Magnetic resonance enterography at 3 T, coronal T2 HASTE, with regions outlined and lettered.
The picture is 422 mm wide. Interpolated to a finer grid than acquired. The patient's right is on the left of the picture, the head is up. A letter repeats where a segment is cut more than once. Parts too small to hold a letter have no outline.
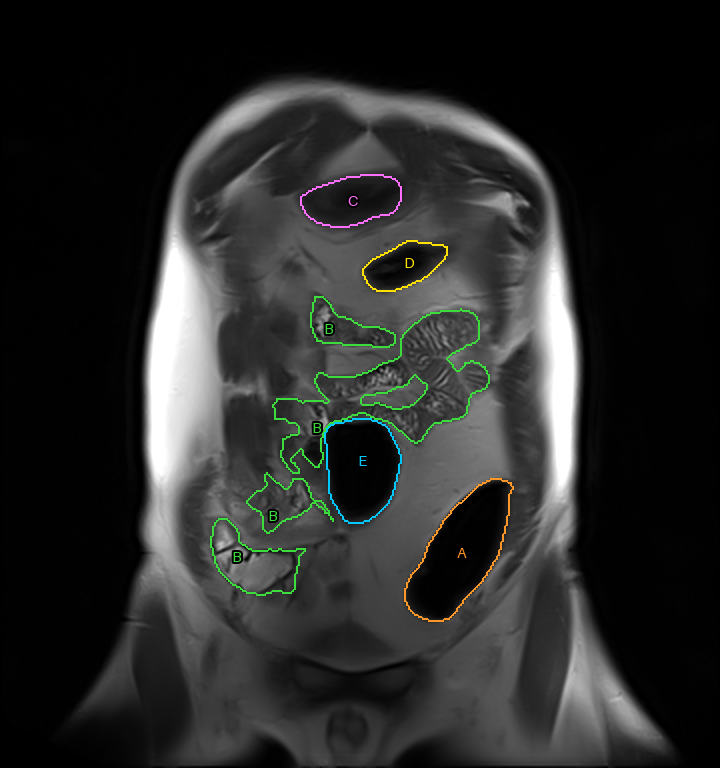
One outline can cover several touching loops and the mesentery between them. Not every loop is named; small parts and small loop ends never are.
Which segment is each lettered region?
A: descending colon
B: jejunum/ileum
C: stomach
D: transverse colon
E: sigmoid colon